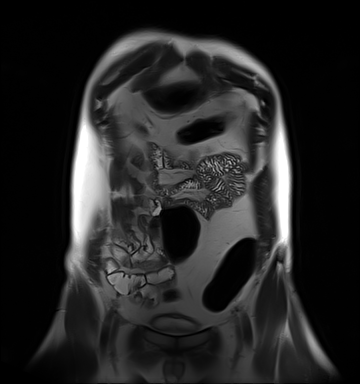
Magnetic resonance enterography at 3 T, coronal T2 HASTE.
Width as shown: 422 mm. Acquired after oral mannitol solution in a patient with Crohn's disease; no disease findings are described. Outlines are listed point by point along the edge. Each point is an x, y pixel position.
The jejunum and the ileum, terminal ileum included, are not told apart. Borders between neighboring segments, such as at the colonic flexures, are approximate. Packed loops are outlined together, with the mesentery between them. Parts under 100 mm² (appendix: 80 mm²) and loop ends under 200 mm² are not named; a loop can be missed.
The slice passes through the stomach on both sides of the midline, the small intestine on both sides of the midline, the transverse colon, the descending colon on the patient's left and the sigmoid colon.
The stomach is seen at outline (182, 81) (191, 81) (206, 87) (208, 90) (206, 99) (187, 111) (162, 113) (153, 108) (143, 95) (144, 92) (152, 88).
The small intestine occupies outline (150, 142) (155, 143) (161, 149) (168, 151) (180, 160) (186, 161) (189, 153) (192, 151) (195, 151) (199, 158) (222, 152) (230, 152) (239, 155) (249, 167) (249, 171) (245, 174) (246, 186) (244, 194) (236, 198) (229, 207) (217, 209) (209, 219) (204, 218) (185, 204) (176, 203) (162, 209) (158, 216) (160, 236) (158, 239) (152, 241) (154, 252) (151, 257) (157, 254) (156, 247) (159, 247) (163, 251) (174, 268) (175, 287) (179, 291) (180, 297) (173, 301) (165, 301) (160, 294) (158, 303) (152, 307) (134, 303) (126, 295) (117, 293) (107, 281) (102, 267) (103, 260) (112, 256) (109, 249) (109, 245) (112, 241) (111, 236) (114, 232) (121, 234) (124, 232) (124, 222) (129, 221) (137, 238) (143, 240) (143, 233) (138, 227) (137, 219) (144, 210) (139, 206) (133, 207) (132, 205) (135, 196) (132, 185) (135, 181) (139, 182) (144, 186) (145, 193) (153, 194) (147, 181) (151, 171) (137, 167) (131, 162) (131, 158) (133, 150) (137, 149) (142, 153) (144, 161) (147, 163) (149, 159) (147, 145), not counting the area inside outline (164, 169) (191, 170) (193, 173) (191, 176) (174, 184) (162, 184) (158, 180) (158, 174), outline (203, 188) (206, 189) (209, 192) (204, 197) (204, 198) (200, 200) (187, 197) (186, 196) (179, 197) (180, 194) (191, 193) (192, 192) (200, 190) and outline (121, 266) (122, 266) (124, 268) (126, 268) (127, 269) (136, 269) (137, 270) (139, 270) (139, 271) (135, 271) (134, 272) (127, 272) (126, 271) (121, 269).
The transverse colon is seen at outline (226, 112) (234, 114) (236, 117) (229, 124) (224, 133) (188, 145) (177, 142) (175, 133) (179, 128) (197, 118) (205, 118).
The descending colon lies at outline (246, 237) (251, 237) (256, 241) (256, 259) (253, 271) (238, 295) (223, 310) (218, 312) (210, 311) (202, 303) (203, 291) (212, 279) (229, 249) (239, 240).
The sigmoid colon is seen at outline (176, 206) (186, 206) (191, 209) (200, 225) (195, 249) (185, 260) (179, 263) (173, 263) (164, 251) (161, 223) (163, 211).